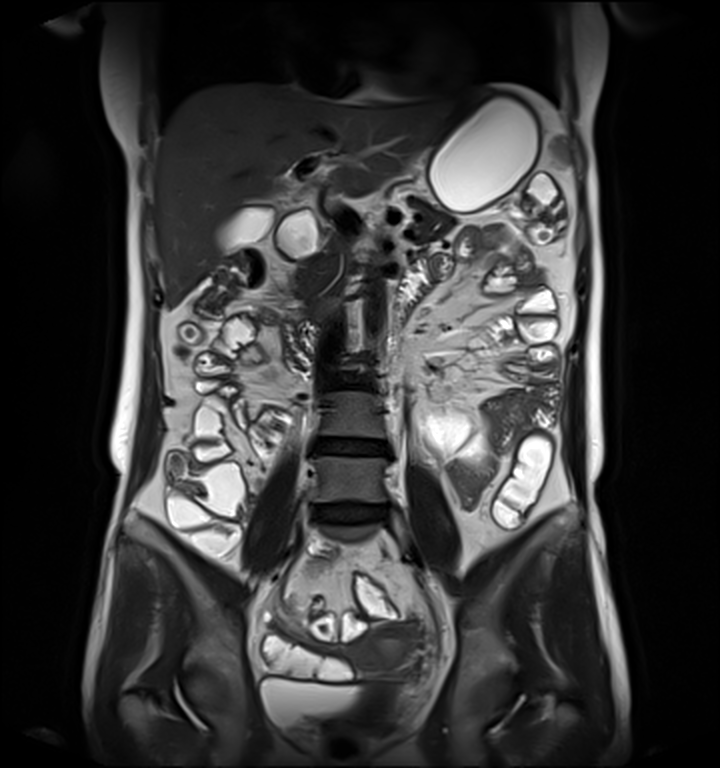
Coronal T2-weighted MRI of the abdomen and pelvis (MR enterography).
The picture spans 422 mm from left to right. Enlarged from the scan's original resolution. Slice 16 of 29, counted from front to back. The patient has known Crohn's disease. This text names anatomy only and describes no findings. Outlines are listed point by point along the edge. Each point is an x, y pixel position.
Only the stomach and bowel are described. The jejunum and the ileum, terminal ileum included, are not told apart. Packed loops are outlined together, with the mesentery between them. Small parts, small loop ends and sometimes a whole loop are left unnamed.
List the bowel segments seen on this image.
Seen on this image: the stomach to the left of the midline, the duodenum on both sides of the midline, the jejunum/ileum on both sides of the midline, the cecum to the right of the midline, the ascending colon to the right of the midline, the transverse colon to the left of the midline, the descending colon to the left of the midline and the sigmoid colon.
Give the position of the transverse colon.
Outline (538, 170) (549, 172) (557, 180) (565, 199) (556, 199) (529, 229) (512, 233) (506, 208).
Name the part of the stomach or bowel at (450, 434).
Sigmoid colon.
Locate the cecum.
Outline (222, 462) (241, 464) (247, 480) (247, 495) (233, 519) (212, 513) (203, 501) (198, 503) (174, 489).
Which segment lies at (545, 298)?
Jejunum/ileum.
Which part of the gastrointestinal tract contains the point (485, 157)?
Stomach.
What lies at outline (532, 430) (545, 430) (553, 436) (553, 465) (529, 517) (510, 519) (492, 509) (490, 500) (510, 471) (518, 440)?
Descending colon.